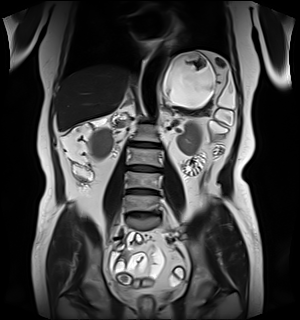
Bowel MRI (enterography), T2-weighted, coronal plane.
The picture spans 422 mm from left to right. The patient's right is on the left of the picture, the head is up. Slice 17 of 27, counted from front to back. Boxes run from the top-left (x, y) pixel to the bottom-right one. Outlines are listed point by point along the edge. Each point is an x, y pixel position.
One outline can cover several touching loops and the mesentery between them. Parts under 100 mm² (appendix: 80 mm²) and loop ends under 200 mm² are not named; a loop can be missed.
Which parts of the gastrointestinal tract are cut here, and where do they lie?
Seen on this image: the stomach, the duodenum on the right side, the small intestine on both sides, the cecum on the right side, the ascending colon on the right side, the descending colon on the left side, the sigmoid colon on both sides and the rectum.
The stomach is seen at box (161, 50) to (216, 108).
The duodenum lies at outline 120,108 121,108 123,112 123,117 116,123 116,126 113,129 114,141 119,143 119,151 115,156 112,156 111,150 114,145 114,138 109,124 109,118 114,112.
The small intestine appears in 4 parts: box (108, 231) to (148, 274); box (149, 248) to (165, 279); box (179, 151) to (206, 178); box (213, 144) to (224, 158).
The cecum lies at box (76, 180) to (90, 191).
The ascending colon occupies outline 101,119 105,119 106,122 95,129 93,134 87,141 87,158 94,172 94,178 92,181 88,179 79,179 77,181 71,171 71,162 64,154 62,149 60,136 74,127 80,126 83,123 99,121.
The descending colon lies in 2 separate regions: outline 210,166 211,166 210,177 204,187 203,201 202,204 201,204 199,202 201,192 200,179 203,172; outline 229,70 230,70 233,85 236,90 234,121 229,127 229,131 222,140 210,142 207,125 208,122 213,118 214,111 217,108 216,100 227,82 227,74.
The sigmoid colon appears in 2 parts: box (115, 272) to (154, 289); box (168, 265) to (185, 287).
Rectum: box (137, 295) to (155, 312).